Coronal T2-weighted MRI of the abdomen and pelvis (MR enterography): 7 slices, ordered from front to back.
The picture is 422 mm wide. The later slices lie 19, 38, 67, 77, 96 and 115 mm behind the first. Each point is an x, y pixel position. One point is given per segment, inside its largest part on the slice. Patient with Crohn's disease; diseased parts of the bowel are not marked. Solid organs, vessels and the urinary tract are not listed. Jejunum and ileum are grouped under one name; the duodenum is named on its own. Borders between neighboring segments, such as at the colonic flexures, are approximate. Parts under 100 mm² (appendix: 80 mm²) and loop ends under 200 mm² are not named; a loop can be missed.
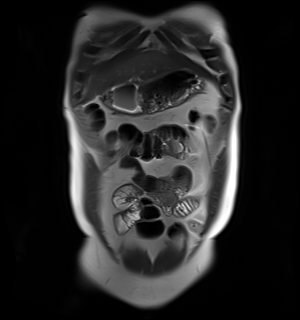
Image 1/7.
Stomach (132, 98), jejunum/ileum (136, 216), transverse colon (128, 132), descending colon (195, 227), sigmoid colon (150, 227).
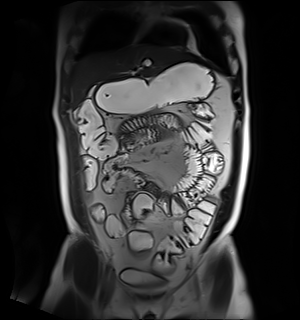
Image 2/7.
Stomach (186, 82), jejunum/ileum (211, 167), transverse colon (95, 140), descending colon (198, 220), sigmoid colon (162, 264).
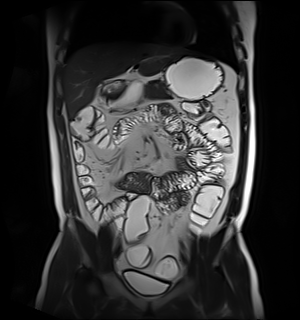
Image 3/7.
Stomach (192, 78), duodenum (114, 86), jejunum/ileum (218, 169), ascending colon (78, 131), transverse colon (90, 116), descending colon (207, 201), sigmoid colon (136, 225).
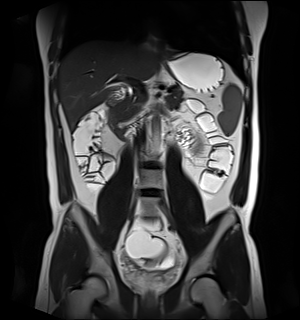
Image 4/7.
Stomach (203, 73), duodenum (126, 134), jejunum/ileum (98, 178), cecum (81, 154), ascending colon (90, 126), transverse colon (190, 102), descending colon (221, 158), sigmoid colon (136, 244), rectum (158, 248).
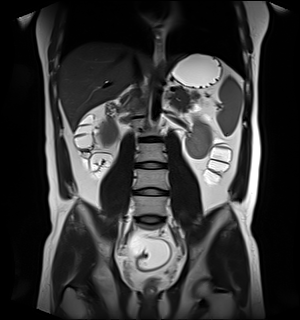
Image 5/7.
Stomach (197, 70), duodenum (111, 107), jejunum/ileum (93, 167), cecum (84, 155), ascending colon (84, 136), descending colon (221, 155), sigmoid colon (138, 243), rectum (159, 252).
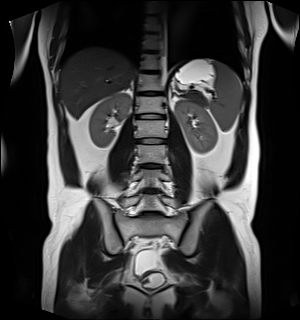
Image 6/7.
Stomach (198, 71), rectum (147, 263).
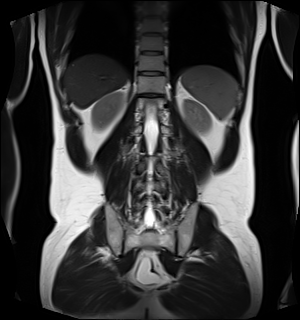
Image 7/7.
Rectum (145, 274).
Summary: stomach on images 1, 2, 3, 4, 5 and 6; duodenum on images 3, 4 and 5; jejunum/ileum on images 1, 2, 3, 4 and 5; cecum on images 4 and 5; ascending colon on images 3, 4 and 5; transverse colon on images 1, 2, 3 and 4; descending colon on images 1, 2, 3, 4 and 5; sigmoid colon on images 1, 2, 3, 4 and 5; rectum on images 4, 5, 6 and 7.